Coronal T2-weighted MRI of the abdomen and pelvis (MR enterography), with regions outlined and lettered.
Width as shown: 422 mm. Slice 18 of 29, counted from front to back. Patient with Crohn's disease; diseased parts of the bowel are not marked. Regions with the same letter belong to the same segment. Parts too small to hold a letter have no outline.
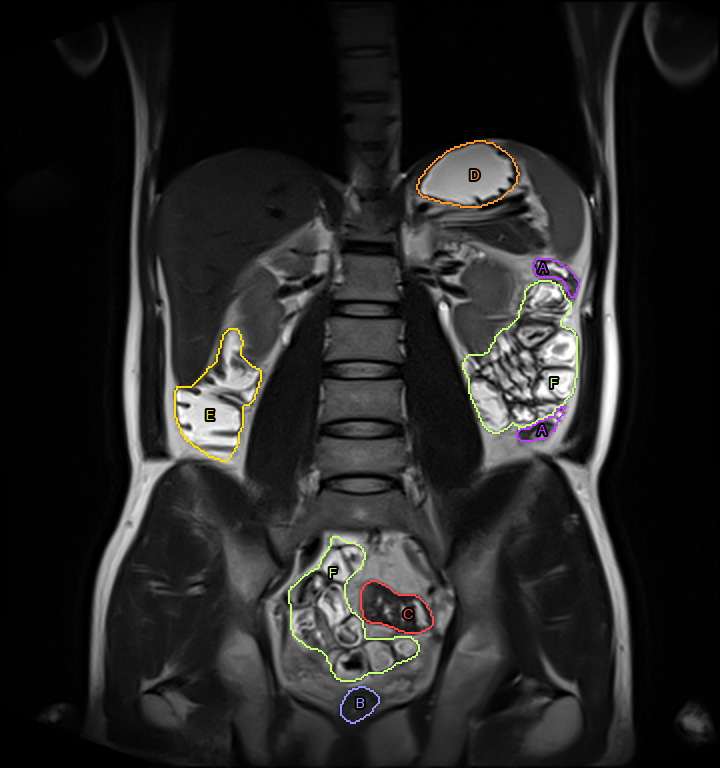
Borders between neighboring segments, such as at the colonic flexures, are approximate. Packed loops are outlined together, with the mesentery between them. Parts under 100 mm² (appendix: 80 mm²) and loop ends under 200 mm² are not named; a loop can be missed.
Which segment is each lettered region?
A: descending colon
B: rectum
C: sigmoid colon
D: stomach
E: ascending colon
F: small bowel